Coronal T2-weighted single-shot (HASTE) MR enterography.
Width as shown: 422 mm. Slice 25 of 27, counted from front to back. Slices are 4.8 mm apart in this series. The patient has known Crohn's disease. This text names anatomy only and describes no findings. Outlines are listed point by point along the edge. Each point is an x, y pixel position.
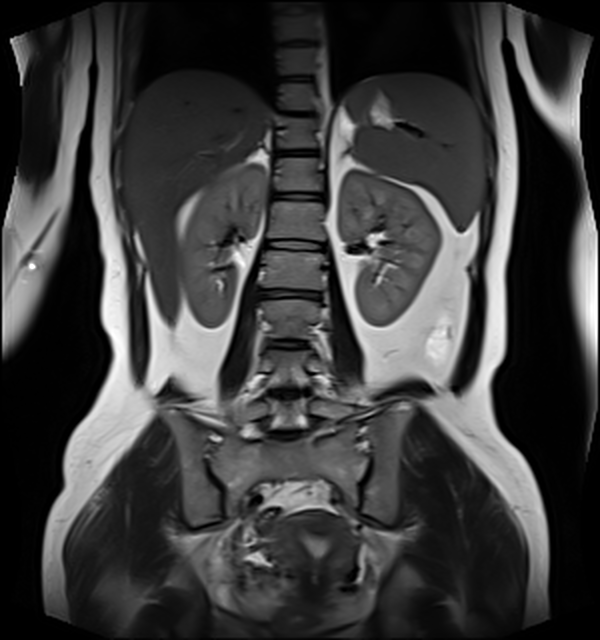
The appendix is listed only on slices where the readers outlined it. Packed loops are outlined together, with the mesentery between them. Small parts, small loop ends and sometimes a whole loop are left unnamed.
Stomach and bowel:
- Stomach: outline 378,92 383,92 389,100 389,113 395,120 391,127 380,127 370,121 368,110
- Small intestine: outline 220,582 235,584 231,591 243,612 241,617 224,613 216,605 214,588
- Descending colon: outline 442,316 451,318 453,341 445,359 438,363 426,355 426,338
- Sigmoid colon: outline 270,506 279,506 283,511 277,516 269,535 258,537 254,529 254,516